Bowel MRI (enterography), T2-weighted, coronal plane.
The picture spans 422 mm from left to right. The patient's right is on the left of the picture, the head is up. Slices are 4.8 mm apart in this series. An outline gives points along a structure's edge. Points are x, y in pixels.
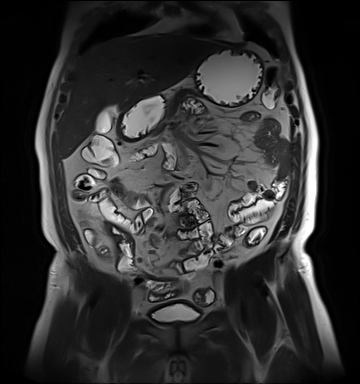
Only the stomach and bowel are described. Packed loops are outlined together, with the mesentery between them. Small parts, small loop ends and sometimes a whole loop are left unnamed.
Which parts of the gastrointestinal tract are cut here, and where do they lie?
The slice passes through the stomach on both sides, the small intestine on both sides, the cecum on the right side, the transverse colon on both sides and the sigmoid colon on both sides.
The stomach appears in 2 parts: outline 155,93 163,95 167,102 165,116 155,131 148,137 134,143 129,143 117,136 115,128 118,114 126,110 137,100; outline 225,47 236,47 257,52 264,64 263,79 256,95 248,102 236,107 225,107 209,101 202,95 193,81 194,72 202,58 203,59.
The small intestine appears in 9 parts: outline 90,167 99,168 106,172 107,175 104,180 95,180 109,186 110,194 118,209 117,211 129,219 140,210 129,208 113,192 110,182 112,178 120,177 122,183 128,189 146,194 150,198 151,203 149,206 152,208 153,213 150,218 145,221 143,232 133,237 135,242 135,262 139,269 134,274 121,275 117,271 115,266 116,253 111,240 101,225 103,219 99,213 98,204 78,202 71,195 74,174 79,171 86,171; outline 98,241 100,241 107,247 107,256 102,256 96,253 95,244; outline 157,140 170,142 173,145 176,155 176,168 173,171 166,170 162,167 164,155 161,150 160,143 158,144 158,148 154,156 146,157 140,160 130,159 135,150 144,149 152,142; outline 146,273 148,273 156,279 172,278 181,282 187,281 190,285 190,290 188,292 182,292 180,289 152,290 146,286 146,280 148,278 145,276; outline 148,233 155,234 159,237 160,243 157,249 149,246 147,241; outline 269,117 274,118 280,123 280,133 292,150 292,163 287,176 287,186 282,200 276,202 270,216 266,220 263,219 256,223 249,223 244,234 236,239 228,249 214,252 209,257 206,267 182,275 178,274 174,268 169,267 169,265 171,261 181,260 184,257 179,253 182,248 188,245 189,239 180,240 178,238 177,231 181,228 178,214 169,215 167,212 168,196 173,188 173,183 175,183 179,189 187,182 197,182 196,197 203,207 207,209 214,232 222,233 227,226 234,225 236,223 228,216 228,206 231,200 237,200 247,194 246,184 248,180 258,180 268,189 272,179 278,175 279,169 273,169 269,164 268,165 264,160 263,151 252,144 252,137 260,128 263,119; outline 184,97 200,99 207,108 206,111 201,114 191,114 182,111 180,107; outline 234,255 235,255 237,258 228,260 225,259 225,264 222,267 214,267 212,265 212,263 217,259 221,258 224,260 226,258; outline 246,110 256,110 260,113 261,116 259,119 256,119 250,123 240,122 238,116 240,114 241,115.
The cecum lies at outline 81,221 85,221 90,227 93,227 96,230 96,240 91,247 83,237 82,227 80,224.
The transverse colon appears in 2 parts: outline 94,132 104,134 112,140 120,156 120,162 116,166 105,167 86,163 81,159 81,147 89,141; outline 274,65 278,66 276,74 282,86 282,89 275,107 273,109 269,109 261,104 260,96 262,89 265,86 265,71 268,67.
The sigmoid colon appears in 3 parts: outline 149,290 157,293 179,290 180,294 174,298 160,302 148,302; outline 207,286 210,286 216,292 216,300 211,305 200,307 193,300 192,294 199,287; outline 262,224 266,224 268,226 268,233 264,240 253,248 242,246 241,242 247,232 252,227.